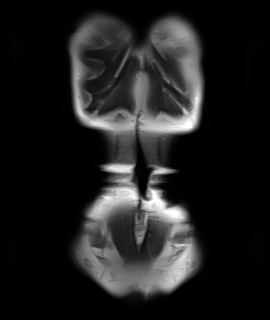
Bowel MRI (enterography), T2-weighted, coronal plane.
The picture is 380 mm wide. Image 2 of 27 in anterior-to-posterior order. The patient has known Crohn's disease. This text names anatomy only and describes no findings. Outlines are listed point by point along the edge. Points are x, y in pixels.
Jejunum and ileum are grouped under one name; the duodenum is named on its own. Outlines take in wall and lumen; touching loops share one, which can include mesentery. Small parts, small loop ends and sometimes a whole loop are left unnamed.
No stomach, small bowel, colon or rectum is identified on this slice.